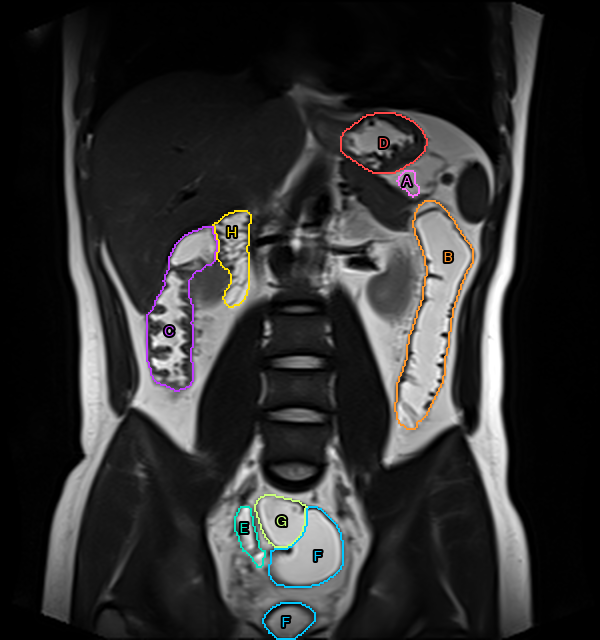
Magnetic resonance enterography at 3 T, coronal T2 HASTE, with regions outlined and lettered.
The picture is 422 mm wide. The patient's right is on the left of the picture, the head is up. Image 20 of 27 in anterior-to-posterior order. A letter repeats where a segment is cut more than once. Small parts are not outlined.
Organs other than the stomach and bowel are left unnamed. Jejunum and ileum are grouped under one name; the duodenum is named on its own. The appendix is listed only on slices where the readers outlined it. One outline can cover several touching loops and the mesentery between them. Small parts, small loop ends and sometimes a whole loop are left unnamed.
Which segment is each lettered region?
A: transverse colon
B: descending colon
C: ascending colon
D: stomach
E: small intestine (jejunum and ileum)
F: rectum
G: sigmoid colon
H: duodenum